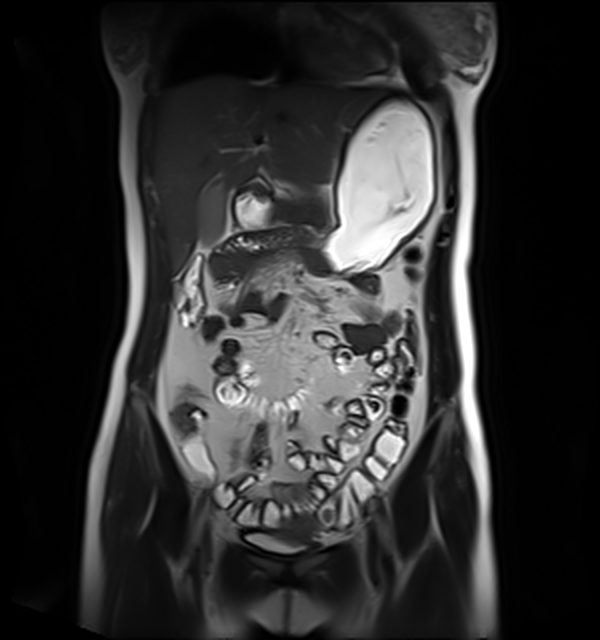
Coronal T2-weighted MRI of the abdomen and pelvis (MR enterography).
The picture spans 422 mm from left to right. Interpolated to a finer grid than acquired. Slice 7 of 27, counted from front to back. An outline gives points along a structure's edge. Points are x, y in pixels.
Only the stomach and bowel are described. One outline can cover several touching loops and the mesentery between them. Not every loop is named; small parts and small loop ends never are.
This slice shows the stomach on both sides of the midline, the jejunum/ileum on both sides of the midline, the appendix on the patient's right, the cecum on the patient's right, the transverse colon on both sides of the midline and the sigmoid colon on the patient's left.
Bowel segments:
- Stomach: outline (248, 182) (271, 190) (275, 200) (275, 227) (240, 229) (236, 225) (232, 217) (232, 198) (238, 188); outline (396, 94) (413, 98) (431, 118) (437, 152) (435, 205) (423, 229) (406, 241) (383, 267) (365, 273) (340, 275) (332, 271) (330, 260) (314, 247) (336, 225) (334, 180) (340, 152) (346, 136) (358, 120) (374, 104)
- Jejunum/ileum: outline (370, 306) (377, 308) (382, 314) (395, 310) (405, 318) (401, 329) (385, 344) (390, 356) (394, 355) (394, 350) (399, 350) (407, 362) (407, 375) (391, 386) (385, 398) (385, 413) (365, 430) (359, 442) (359, 455) (345, 464) (345, 469) (339, 476) (339, 485) (321, 502) (315, 513) (290, 519) (277, 529) (240, 527) (232, 521) (227, 511) (214, 505) (210, 486) (200, 479) (180, 453) (180, 434) (185, 434) (190, 429) (188, 402) (207, 412) (207, 419) (199, 428) (199, 433) (203, 436) (217, 468) (218, 482) (239, 480) (252, 471) (250, 452) (254, 432) (258, 424) (265, 424) (271, 467) (265, 479) (254, 483) (243, 495) (248, 500) (281, 500) (272, 491) (272, 482) (305, 486) (312, 475) (311, 469) (296, 471) (286, 463) (286, 442) (295, 440) (302, 450) (325, 452) (322, 436) (335, 436) (340, 424) (346, 419) (343, 413) (334, 415) (328, 411) (328, 400) (337, 398) (343, 404) (352, 398) (359, 398) (374, 381) (372, 368) (363, 355) (355, 360) (349, 373) (340, 373) (332, 361) (330, 350) (312, 341) (312, 332) (333, 332) (345, 344) (342, 324) (363, 324) (366, 320) (362, 312); outline (242, 290) (259, 290) (266, 300) (278, 292) (285, 292) (289, 301) (275, 323) (268, 323) (263, 315) (257, 313) (244, 313) (245, 323) (241, 327) (232, 327) (226, 321) (225, 327) (213, 341) (204, 341) (197, 327) (188, 327) (204, 312) (223, 316) (220, 304) (233, 304); outline (288, 226) (301, 226) (315, 234) (315, 241) (309, 247) (323, 254) (331, 264) (331, 269) (323, 277) (312, 275) (306, 262) (290, 251) (277, 261) (258, 267) (243, 287) (233, 291) (216, 289) (208, 271) (208, 256) (216, 246) (238, 232) (285, 230); outline (226, 338) (235, 338) (239, 342) (241, 349) (237, 359) (247, 360) (253, 366) (259, 378) (259, 383) (251, 390) (256, 398) (273, 402) (287, 398) (300, 388) (305, 390) (305, 399) (293, 427) (288, 427) (279, 415) (271, 411) (260, 413) (253, 407) (228, 407) (214, 397) (212, 386) (216, 374) (212, 362) (220, 355) (220, 344); outline (358, 274) (377, 274) (381, 280) (381, 291) (377, 295) (366, 295) (356, 289) (348, 278)
- Appendix: outline (238, 440) (241, 442) (241, 447) (239, 448) (239, 465) (235, 471) (232, 471) (230, 468) (234, 463) (234, 446)
- Cecum: outline (178, 402) (189, 404) (189, 429) (185, 433) (180, 433) (170, 421) (170, 412)
- Transverse colon: outline (196, 252) (205, 256) (205, 311) (191, 325) (184, 325) (178, 319) (178, 308) (172, 299) (172, 286); outline (406, 310) (415, 312) (419, 338) (417, 383) (409, 391) (400, 387) (408, 377) (408, 362) (398, 349) (398, 340) (408, 339) (408, 324) (404, 317); outline (408, 244) (417, 244) (423, 252) (421, 261) (415, 266) (419, 270) (419, 279) (415, 283) (408, 281) (404, 275) (406, 262) (402, 257) (402, 250)
- Sigmoid colon: outline (388, 416) (403, 418) (407, 424) (407, 449) (403, 457) (391, 475) (377, 486) (375, 495) (361, 506) (351, 527) (343, 531) (324, 529) (318, 521) (320, 506) (338, 489) (346, 474) (362, 463) (372, 438)